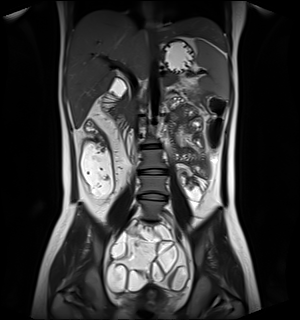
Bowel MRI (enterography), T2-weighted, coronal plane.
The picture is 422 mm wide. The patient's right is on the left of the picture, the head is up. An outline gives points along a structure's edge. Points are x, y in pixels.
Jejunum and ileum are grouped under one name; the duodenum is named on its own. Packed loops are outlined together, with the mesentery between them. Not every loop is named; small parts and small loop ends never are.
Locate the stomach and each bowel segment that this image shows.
The slice passes through the stomach, the duodenum on the patient's right, the small bowel on both sides of the midline, the ascending colon on the patient's right, the transverse colon on the patient's right, the descending colon on the patient's left and the sigmoid colon on the patient's left.
The stomach occupies outline 175,39 185,41 194,52 192,66 181,73 171,72 161,59 163,47 168,42.
The duodenum lies in 2 separate regions: outline 114,77 120,77 125,81 127,85 127,92 122,99 116,103 110,113 111,116 108,116 101,110 101,99 107,91 108,86; outline 119,115 122,115 133,128 132,156 130,160 126,154 123,141 115,125 114,118 116,118.
Small bowel, 3 separate parts: outline 134,219 147,226 153,226 163,222 170,229 172,240 177,249 177,259 161,281 155,282 149,280 136,291 128,290 125,292 115,293 106,286 105,271 108,264 122,263 125,265 128,271 132,269 147,271 150,268 151,262 156,256 156,244 149,242 131,231 131,223; outline 124,231 127,233 126,255 119,259 114,259 110,255 110,248; outline 173,90 178,92 185,98 186,96 184,93 186,92 195,92 206,95 202,99 202,102 207,111 206,114 203,116 202,133 205,144 205,155 210,163 211,176 209,179 209,184 196,207 191,205 183,189 173,158 171,138 168,131 170,111 165,104 166,99 170,96 169,94, not counting the area inside outline 179,132 188,135 190,143 187,143 182,146 180,145 176,140 176,135.
The ascending colon lies at outline 100,129 105,134 112,151 115,177 113,192 103,202 96,199 90,193 88,186 79,170 79,156 83,140 85,138 94,138 99,133.
The transverse colon lies at outline 89,118 93,119 96,123 99,129 98,133 95,134 84,131 83,126.
The descending colon occupies outline 211,94 217,95 226,103 222,128 219,137 220,141 216,151 214,152 211,151 210,144 208,141 208,121 211,116 203,102 204,97.
The sigmoid colon lies at outline 182,265 186,265 189,273 189,279 183,289 180,291 172,291 167,284 167,280 171,276 172,272.